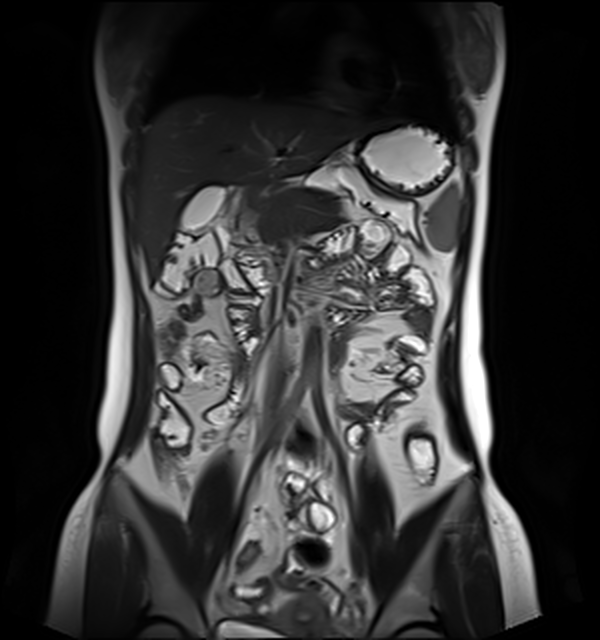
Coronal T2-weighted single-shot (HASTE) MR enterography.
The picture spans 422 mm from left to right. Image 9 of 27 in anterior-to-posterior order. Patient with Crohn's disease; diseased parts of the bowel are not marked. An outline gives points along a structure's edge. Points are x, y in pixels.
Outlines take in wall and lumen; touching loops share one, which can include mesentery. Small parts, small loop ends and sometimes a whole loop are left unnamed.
The slice passes through the stomach on both sides of the midline, the duodenum, the small intestine on both sides of the midline, the appendix on the patient's right, the ascending colon on the patient's right, the transverse colon on both sides of the midline, the descending colon on the patient's left and the sigmoid colon.
{"stomach": "outline (276, 178) (285, 180) (287, 187) (272, 191) (265, 207) (258, 209) (253, 205) (244, 205) (242, 196) (246, 190); outline (402, 124) (431, 126) (453, 146) (453, 171) (441, 185) (425, 195) (386, 193) (373, 183) (370, 185) (356, 167) (354, 152) (364, 138)", "duodenum": "outline (350, 224) (359, 224) (365, 230) (363, 239) (355, 242) (351, 255) (335, 265) (330, 263) (323, 269) (312, 269) (306, 263) (306, 258) (318, 255) (316, 242)", "small intestine": "outline (242, 248) (265, 260) (267, 277) (273, 284) (273, 291) (259, 308) (259, 323) (265, 332) (265, 343) (251, 358) (251, 371) (243, 398) (243, 413) (237, 423) (223, 427) (202, 419) (202, 412) (206, 408) (226, 397) (232, 366) (240, 359) (234, 334) (224, 313) (226, 292) (222, 291) (213, 297) (204, 295) (205, 313) (193, 323) (183, 322) (185, 337) (179, 345) (189, 344) (198, 332) (204, 330) (211, 330) (217, 336) (217, 343) (204, 345) (197, 350) (207, 364) (203, 377) (199, 381) (184, 379) (181, 389) (177, 393) (169, 394) (189, 414) (193, 426) (191, 445) (172, 451) (166, 432) (161, 427) (156, 427) (158, 418) (164, 413) (156, 403) (156, 392) (160, 387) (158, 366) (168, 357) (162, 330) (170, 320) (178, 317) (176, 308) (189, 302) (202, 289) (202, 282) (210, 274) (227, 266) (234, 254); outline (262, 576) (267, 576) (269, 584) (265, 601) (254, 603) (251, 611) (245, 615) (228, 615) (220, 609) (218, 596) (222, 592) (231, 594) (232, 590) (228, 588) (232, 582) (247, 584); outline (248, 540) (261, 544) (261, 549) (245, 566) (243, 573) (238, 575) (236, 573) (236, 556) (242, 551) (244, 542); outline (288, 546) (295, 550) (303, 564) (303, 575) (307, 582) (307, 589) (303, 593) (290, 593) (276, 581) (276, 566); outline (288, 460) (319, 472) (327, 480) (331, 488) (331, 505) (337, 514) (333, 535) (329, 539) (321, 535) (288, 539) (284, 535) (286, 508) (280, 499) (280, 482) (288, 471); outline (370, 218) (385, 222) (393, 237) (409, 248) (413, 263) (421, 266) (433, 282) (437, 305) (429, 351) (413, 358) (425, 372) (423, 383) (415, 388) (415, 399) (400, 405) (379, 431) (372, 429) (363, 447) (354, 453) (344, 439) (344, 430) (350, 422) (336, 415) (336, 402) (340, 398) (352, 402) (379, 402) (399, 388) (393, 373) (376, 373) (372, 368) (378, 362) (392, 359) (392, 354) (386, 349) (390, 338) (410, 331) (402, 319) (402, 312) (397, 309) (370, 313) (367, 319) (357, 324) (355, 335) (347, 342) (347, 357) (343, 365) (332, 373) (330, 344) (334, 326) (328, 317) (328, 308) (340, 303) (336, 299) (338, 288) (334, 276) (340, 262) (352, 255) (356, 242) (364, 239) (366, 230) (360, 224)", "appendix": "outline (182, 472) (185, 472) (185, 483) (189, 484) (187, 493) (178, 489) (176, 481) (176, 476)", "ascending colon": "outline (156, 428) (165, 432) (172, 452) (178, 448) (185, 448) (189, 452) (189, 459) (174, 469) (167, 479) (158, 475) (158, 460) (154, 457) (148, 441) (148, 436)", "transverse colon": "outline (216, 226) (227, 230) (231, 236) (223, 250) (221, 263) (213, 269) (200, 271) (193, 278) (193, 289) (185, 295) (175, 299) (158, 295) (152, 284) (162, 271) (174, 234) (199, 234); outline (342, 162) (357, 168) (374, 190) (417, 200) (417, 221) (408, 219) (396, 229) (387, 219) (354, 203) (341, 189) (306, 183) (306, 176) (312, 170) (333, 168)", "descending colon": "outline (408, 220) (417, 222) (417, 227) (421, 234) (421, 241) (427, 250) (425, 255) (416, 247) (416, 244) (407, 235) (400, 235) (398, 233) (400, 224) (403, 224); outline (412, 422) (423, 422) (437, 436) (437, 471) (418, 471) (414, 475) (406, 467) (400, 430)", "sigmoid colon": "outline (296, 538) (321, 538) (327, 542) (331, 546) (329, 565) (323, 569) (306, 567) (292, 547); outline (316, 574) (325, 576) (342, 594) (349, 590) (355, 596) (357, 603) (365, 610) (363, 623) (354, 625) (349, 619) (340, 621) (332, 615) (328, 609) (330, 606) (318, 599) (322, 596) (310, 583) (312, 576)"}